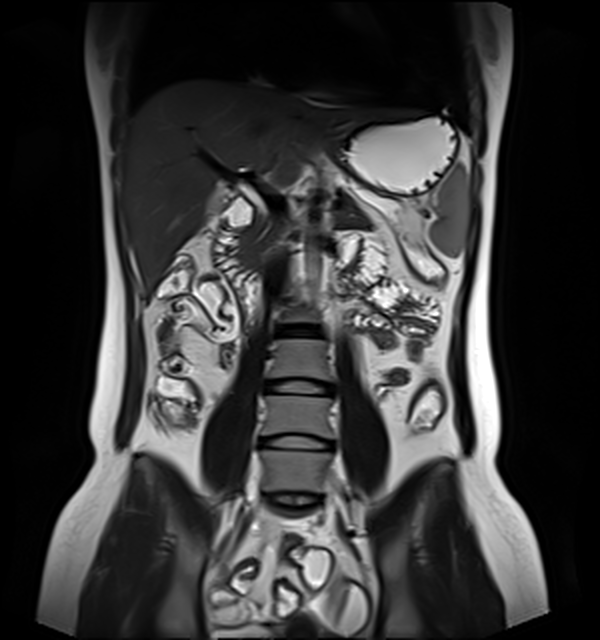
Coronal T2-weighted single-shot (HASTE) MR enterography.
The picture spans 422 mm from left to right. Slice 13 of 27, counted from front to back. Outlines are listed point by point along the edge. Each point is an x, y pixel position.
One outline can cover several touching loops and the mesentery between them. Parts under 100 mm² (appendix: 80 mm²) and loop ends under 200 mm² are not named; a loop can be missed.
The slice passes through the stomach to the left of the midline, the duodenum to the right of the midline, the small intestine (jejunum and ileum) on both sides of the midline, the appendix to the right of the midline, the ascending colon to the right of the midline, the transverse colon on both sides of the midline, the descending colon to the left of the midline and the sigmoid colon.
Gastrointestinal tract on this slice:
- Stomach: outline 426,114 447,118 459,134 459,151 453,165 427,193 415,197 378,195 358,185 336,165 336,148 354,130 368,124 397,122
- Duodenum: outline 236,194 247,196 255,206 255,221 239,234 239,257 248,268 261,274 261,305 257,321 245,333 240,331 240,316 230,288 210,259 210,242 220,212
- Small intestine (jejunum and ileum): outline 206,270 219,272 235,302 239,316 239,331 233,338 235,357 231,369 220,367 220,342 204,339 193,323 185,328 181,347 195,366 193,379 205,394 205,409 197,416 195,425 176,429 162,415 162,398 146,395 148,386 158,377 154,371 160,359 154,345 156,328 162,314 178,296 192,295 196,276; outline 246,556 257,558 261,567 249,576 249,589 240,598 253,602 262,612 271,612 274,609 274,578 283,576 299,590 297,605 283,619 252,619 233,625 210,623 208,606 214,601 212,588 216,584 225,584 228,576 234,573 236,562; outline 344,234 359,234 362,238 377,240 387,254 387,275 394,280 403,280 414,290 437,300 441,308 439,327 419,363 412,363 406,357 405,335 398,333 397,345 382,351 365,333 358,333 346,323 346,314 356,307 356,300 338,291 340,240; outline 394,366 407,368 411,372 411,379 401,387 392,387 387,397 378,399 374,388 384,381 382,374
- Appendix: outline 154,416 159,416 161,418 161,421 167,430 167,435 169,436 169,441 167,443 164,443 154,433 154,428 156,427 152,421
- Ascending colon: outline 150,398 157,398 159,400 161,415 175,426 175,433 166,429 166,426 159,415 154,415 151,418 155,427 152,427 148,423 148,420 144,415 144,406; outline 160,282 167,282 172,286 177,286 178,288 181,288 181,291 183,293 181,295 178,295 173,300 173,303 170,305 172,303 171,301 168,301 167,299 165,301 162,301 161,299 158,299 156,297 156,294 154,293 154,288 156,287 156,284 159,284
- Transverse colon: outline 178,254 189,254 195,264 191,295 184,293 177,285 162,281 172,269 174,258; outline 358,186 375,192 380,198 391,198 399,202 399,221 386,221 379,209 368,205 354,191
- Descending colon: outline 400,230 417,232 443,262 447,268 447,281 441,289 422,283 408,271 398,247; outline 428,378 437,380 445,392 445,413 431,431 412,433 406,427 408,406 416,390
- Sigmoid colon: outline 288,532 299,534 306,546 325,546 335,554 335,567 326,588 334,580 351,576 369,590 371,611 353,639 340,637 310,611 308,604 322,592 310,593 302,585 296,568 282,559 280,542